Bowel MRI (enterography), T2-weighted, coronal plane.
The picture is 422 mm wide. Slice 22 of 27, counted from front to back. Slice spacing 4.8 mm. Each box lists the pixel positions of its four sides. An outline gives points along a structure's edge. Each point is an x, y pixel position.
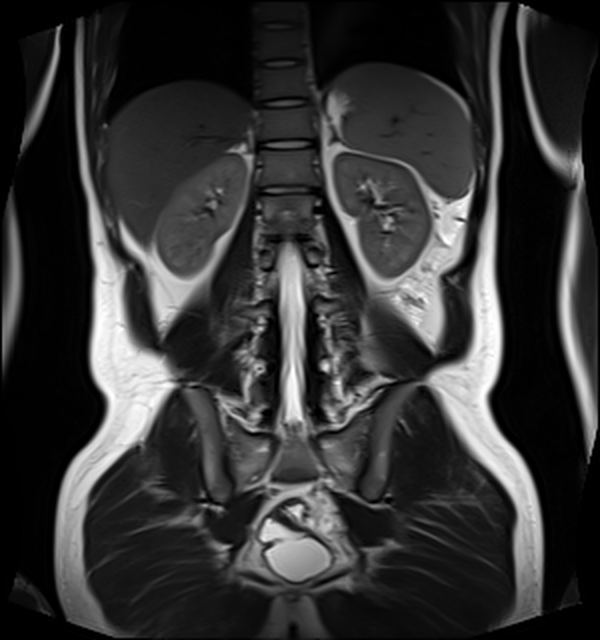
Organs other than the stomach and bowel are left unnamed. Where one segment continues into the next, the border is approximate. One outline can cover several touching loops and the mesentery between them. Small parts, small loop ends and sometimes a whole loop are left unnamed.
The slice passes through the stomach on the patient's left, the descending colon on the patient's left, the sigmoid colon and the rectum.
Gastrointestinal tract on this slice:
- Stomach: box left=324, top=86, right=353, bottom=125
- Descending colon: outline (464, 192) (471, 196) (465, 229) (447, 250) (433, 274) (433, 287) (427, 307) (413, 319) (404, 317) (392, 305) (392, 294) (402, 276) (420, 261) (434, 241) (432, 198) (439, 196) (446, 200) (457, 200)
- Sigmoid colon: outline (288, 498) (305, 500) (313, 521) (306, 523) (305, 527) (296, 525) (286, 515) (284, 500)
- Rectum: outline (280, 502) (285, 502) (285, 515) (296, 526) (311, 530) (333, 550) (333, 565) (307, 583) (286, 583) (276, 577) (260, 557) (262, 546) (256, 539) (258, 524)